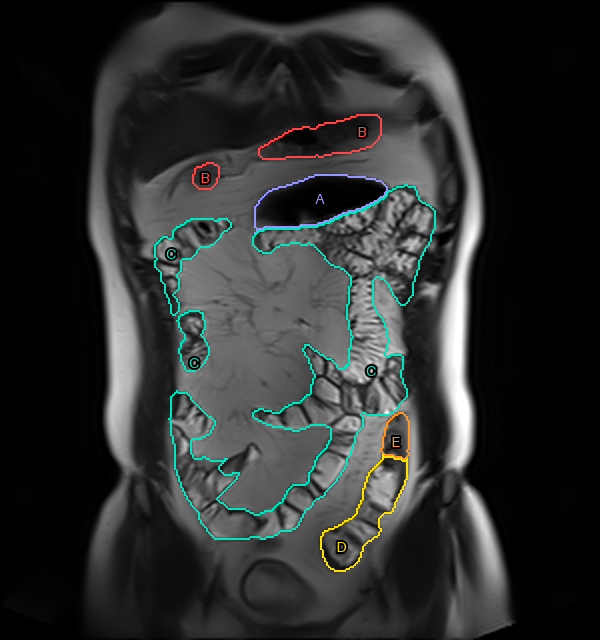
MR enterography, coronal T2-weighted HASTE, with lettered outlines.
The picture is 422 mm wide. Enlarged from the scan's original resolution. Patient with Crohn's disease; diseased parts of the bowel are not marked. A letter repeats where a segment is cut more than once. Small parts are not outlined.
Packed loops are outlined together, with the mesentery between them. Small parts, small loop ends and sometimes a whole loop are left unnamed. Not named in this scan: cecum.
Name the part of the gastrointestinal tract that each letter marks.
A: transverse colon
B: stomach
C: small bowel
D: sigmoid colon
E: descending colon